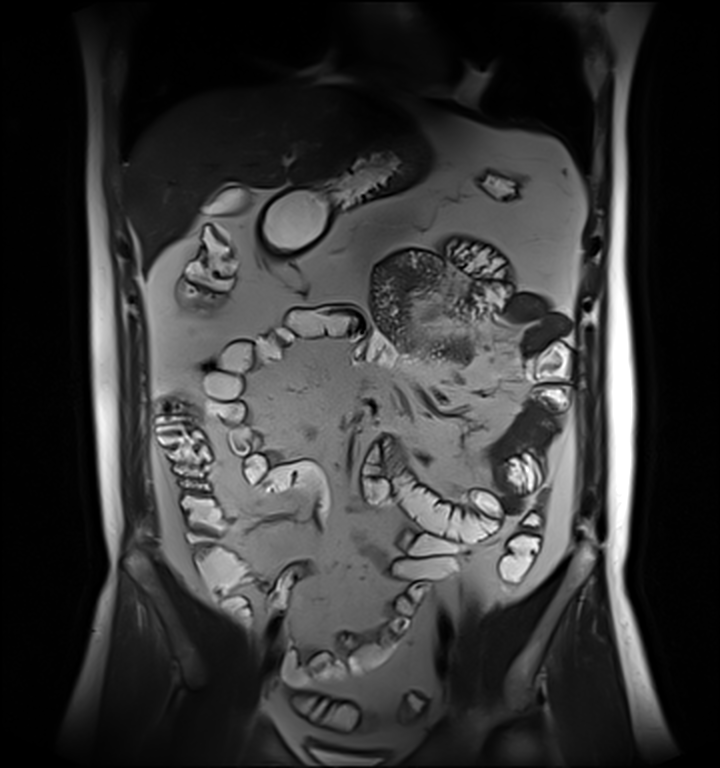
Coronal T2-weighted MRI of the abdomen and pelvis (MR enterography).
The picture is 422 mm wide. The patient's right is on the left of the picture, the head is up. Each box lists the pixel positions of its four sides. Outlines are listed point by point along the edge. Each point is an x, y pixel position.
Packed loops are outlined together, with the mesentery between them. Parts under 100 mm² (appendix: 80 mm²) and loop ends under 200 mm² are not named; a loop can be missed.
The slice passes through the stomach on both sides of the midline, the small bowel on both sides of the midline, the cecum to the right of the midline, the ascending colon to the right of the midline, the transverse colon on both sides of the midline, the descending colon to the left of the midline and the sigmoid colon on both sides of the midline.
The stomach lies at outline (416, 136) (425, 136) (435, 150) (435, 167) (419, 185) (393, 197) (340, 211) (329, 233) (299, 257) (278, 261) (262, 251) (254, 226) (260, 208) (276, 192) (288, 186) (325, 186) (364, 150) (376, 144) (409, 142).
The small bowel appears in 3 parts: outline (450, 234) (465, 234) (497, 246) (513, 264) (517, 289) (543, 294) (571, 320) (565, 339) (573, 348) (573, 393) (563, 431) (547, 450) (547, 477) (525, 498) (521, 513) (506, 517) (493, 537) (472, 545) (459, 558) (455, 575) (433, 584) (419, 604) (411, 627) (381, 667) (339, 681) (308, 681) (305, 687) (292, 687) (280, 675) (288, 644) (304, 656) (314, 650) (335, 652) (338, 632) (369, 632) (381, 626) (388, 619) (388, 602) (406, 587) (405, 581) (388, 577) (368, 553) (381, 550) (390, 558) (397, 556) (396, 534) (410, 523) (395, 505) (372, 507) (364, 503) (358, 474) (368, 446) (382, 432) (395, 434) (405, 446) (409, 465) (417, 477) (452, 502) (470, 488) (493, 490) (486, 448) (514, 421) (530, 391) (518, 351) (526, 326) (492, 321) (489, 317) (464, 323) (447, 315) (419, 324) (430, 338) (467, 334) (475, 342) (475, 357) (467, 365) (413, 355) (400, 359) (393, 367) (352, 363) (350, 344) (345, 339) (318, 337) (298, 339) (279, 361) (250, 371) (245, 376) (243, 399) (249, 406) (251, 427) (263, 436) (263, 449) (277, 452) (284, 460) (311, 458) (327, 474) (331, 507) (321, 521) (314, 517) (314, 502) (299, 491) (264, 493) (246, 483) (242, 462) (226, 441) (228, 428) (206, 411) (200, 374) (214, 369) (214, 356) (230, 340) (255, 338) (277, 326) (290, 308) (349, 302) (369, 318) (372, 266) (400, 248) (433, 250), excluding the area inside outline (450, 266) (467, 276) (469, 281) (463, 289) (460, 289) (452, 281) (448, 271); outline (242, 584) (245, 585) (239, 591) (249, 598) (253, 608) (253, 621) (249, 625) (228, 615) (218, 605) (222, 598); outline (294, 560) (309, 560) (313, 564) (313, 573) (293, 586) (285, 613) (270, 613) (266, 596) (252, 581) (250, 570) (258, 578) (271, 582) (286, 564).
Cecum: outline (186, 530) (201, 534) (202, 540) (235, 550) (247, 562) (251, 581) (242, 583) (219, 601) (212, 601) (194, 571) (190, 546) (184, 539).
The ascending colon lies in 2 separate regions: outline (168, 394) (189, 396) (203, 412) (203, 429) (215, 456) (207, 477) (227, 520) (225, 531) (215, 537) (186, 529) (178, 507) (180, 488) (176, 476) (152, 429) (150, 406); box left=174, top=264, right=235, bottom=317.
The transverse colon lies in 2 separate regions: outline (206, 222) (223, 224) (231, 232) (231, 243) (239, 262) (237, 279) (226, 275) (219, 267) (205, 263) (182, 271) (198, 249) (200, 228); box left=474, top=168, right=523, bottom=203.
The descending colon lies at outline (544, 488) (551, 488) (551, 495) (545, 510) (541, 551) (519, 585) (504, 587) (496, 573) (496, 562) (504, 553) (504, 542) (518, 529) (520, 520) (532, 509) (536, 496).
The sigmoid colon lies in 2 separate regions: box left=284, top=686, right=363, bottom=733; box left=396, top=690, right=429, bottom=723.